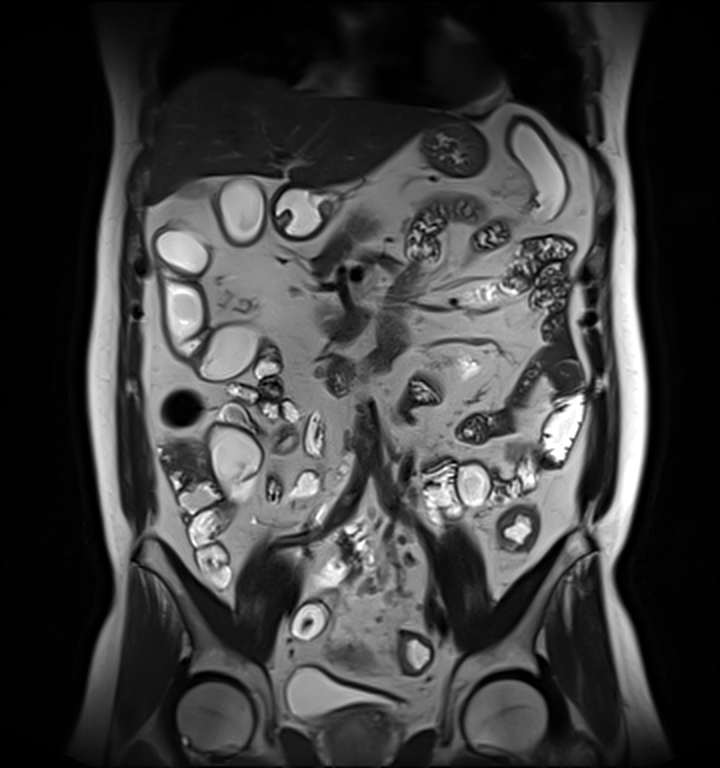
Coronal T2-weighted single-shot (HASTE) MR enterography.
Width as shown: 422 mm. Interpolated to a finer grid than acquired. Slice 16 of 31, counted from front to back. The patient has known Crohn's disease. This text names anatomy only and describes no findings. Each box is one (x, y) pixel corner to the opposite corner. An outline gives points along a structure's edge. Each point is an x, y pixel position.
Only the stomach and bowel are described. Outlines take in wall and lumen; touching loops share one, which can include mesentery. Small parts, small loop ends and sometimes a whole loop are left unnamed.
The stomach appears in 2 parts: box (270, 182) to (341, 241); box (420, 118) to (489, 177).
The duodenum lies at outline 418,258 419,269 415,272 413,291 401,302 405,349 381,373 360,375 345,395 328,393 322,387 322,378 316,375 316,366 325,366 334,358 347,358 354,366 366,363 366,356 380,345 378,318 386,305 386,296 406,271 410,260.
Small intestine, 7 separate parts: outline 262,338 273,340 281,352 285,395 301,412 295,426 299,437 308,414 317,410 325,424 325,449 321,457 310,457 300,443 287,455 274,453 272,438 280,424 270,423 253,412 265,430 259,438 263,463 253,493 235,506 231,523 219,536 229,552 233,577 225,589 216,589 194,561 184,524 192,521 190,514 201,514 224,495 200,442 212,423 212,410 228,397 224,382 238,376 238,380 248,379 244,372 258,355; box (264, 468) to (323, 503); outline 358,516 369,520 369,539 383,582 381,591 360,595 361,577 344,583 339,588 339,599 325,631 311,641 294,639 288,627 290,618 310,595 312,574 330,556 338,553 334,530; outline 414,374 423,374 439,384 443,399 437,405 414,407 411,410 413,421 406,423 398,417 398,404; outline 442,194 471,194 479,198 485,206 485,217 477,223 450,221 439,234 441,259 437,265 430,265 419,257 406,259 404,236 410,214 419,212 432,198; outline 540,234 563,234 577,242 577,251 569,262 567,323 585,372 583,425 565,465 542,471 531,493 493,507 466,509 461,517 445,525 434,525 424,511 420,495 420,470 426,462 442,456 456,460 473,458 490,468 509,472 506,446 512,442 535,444 542,420 550,411 550,384 542,379 535,386 529,405 515,414 515,433 494,437 481,445 464,443 454,433 468,414 499,410 528,360 544,345 540,335 542,316 528,305 525,295 510,297 491,311 474,307 470,299 472,280 501,278 514,259 518,242; box (470, 218) to (511, 253).
The cecum lies at outline 182,440 195,440 203,446 211,475 223,492 219,501 197,515 188,513 176,501 160,467 162,450.
The ascending colon appears in 2 parts: box (158, 388) to (205, 429); box (212, 176) to (265, 247).
The transverse colon appears in 2 parts: outline 164,224 185,226 211,246 211,265 199,278 211,310 209,327 247,322 261,334 259,351 249,367 227,381 212,383 200,379 193,369 180,367 166,347 156,283 158,264 152,251 152,234; outline 514,114 533,118 545,130 567,170 569,199 551,221 532,221 526,213 532,182 504,145 504,130.
The sigmoid colon appears in 3 parts: box (330, 644) to (375, 671); box (392, 628) to (435, 677); box (496, 506) to (539, 553).